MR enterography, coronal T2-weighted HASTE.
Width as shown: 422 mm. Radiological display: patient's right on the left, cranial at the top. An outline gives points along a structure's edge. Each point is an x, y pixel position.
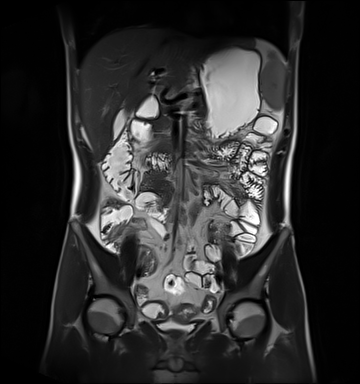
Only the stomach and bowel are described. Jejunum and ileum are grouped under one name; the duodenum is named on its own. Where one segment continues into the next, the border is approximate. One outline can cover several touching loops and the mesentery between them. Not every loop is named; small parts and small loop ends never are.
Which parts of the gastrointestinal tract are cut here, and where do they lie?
Seen on this image: the stomach on both sides of the midline, the duodenum, the small intestine on both sides of the midline, the cecum to the right of the midline, the ascending colon to the right of the midline, the transverse colon on both sides of the midline and the sigmoid colon to the left of the midline.
The stomach lies in 2 separate regions: outline 134,117 150,120 152,136 147,144 144,145 137,142 128,131 129,123; outline 222,44 234,44 244,48 256,49 260,53 262,57 259,72 261,107 256,118 233,136 224,140 212,140 207,136 203,123 206,115 206,106 198,81 197,71 203,59 213,49.
Duodenum, 3 separate parts: outline 152,92 156,93 160,103 160,115 154,119 145,119 134,116 135,109 143,101 147,94; outline 154,151 166,152 172,157 172,163 168,171 154,169 148,165 146,157; outline 195,119 198,119 202,122 203,128 196,134 197,138 194,140 193,147 195,149 195,156 188,158 187,150 189,148 187,145 187,133 191,129 191,123.
The small intestine lies in 7 separate regions: outline 132,218 144,219 147,223 146,229 139,228 132,233 125,234 122,239 117,240 123,233 124,227 130,223; outline 137,284 142,284 147,287 147,298 149,300 163,301 170,311 178,303 188,303 194,307 200,308 203,299 207,296 214,296 216,302 211,313 207,313 201,309 200,315 196,315 189,320 179,320 171,316 150,319 143,315 135,301 133,291; outline 149,167 154,170 168,172 165,177 167,182 166,204 168,212 164,224 166,231 164,236 161,236 150,225 147,214 134,205 134,201 140,191 143,174; outline 148,250 150,251 150,253 156,261 156,268 150,275 139,276 138,267 140,256; outline 168,274 172,274 184,280 185,288 182,295 174,295 163,289 162,281; outline 191,236 193,236 197,241 193,249 195,259 207,260 215,266 215,270 212,271 212,274 218,284 219,291 209,292 204,288 191,284 189,281 184,278 184,272 187,271 182,267 182,263 186,251 186,244; outline 267,138 274,141 275,147 267,154 268,168 264,182 262,204 261,206 253,204 258,215 258,225 255,227 258,233 240,232 232,237 227,236 233,227 230,220 235,219 224,212 217,199 208,206 202,203 202,184 206,181 218,180 219,170 203,162 200,156 201,151 206,147 228,139 238,139 251,146 252,151 255,151 257,144, not counting the area inside outline 241,199 245,199 243,199 241,201 240,201 238,203 237,202 237,201 238,201 239,200 240,200.
The cecum is seen at outline 109,226 123,226 121,234 115,240 119,244 119,250 117,253 107,249 99,237 100,230 103,230.
Ascending colon: outline 109,198 116,198 124,203 131,204 133,214 125,225 109,225 100,229 99,213.
The transverse colon lies in 2 separate regions: outline 123,129 127,131 128,138 133,147 132,165 142,174 139,191 131,203 124,202 118,198 116,192 105,180 101,170 104,156; outline 262,114 269,115 274,118 278,123 277,129 270,137 259,141 253,147 248,143 244,142 242,139 251,130 252,124 257,117.
The sigmoid colon appears in 2 parts: outline 208,240 212,245 219,243 220,254 216,263 213,263 210,259 207,259 204,256 202,246; outline 240,233 253,234 254,246 249,253 241,257 236,257 233,254 233,239.